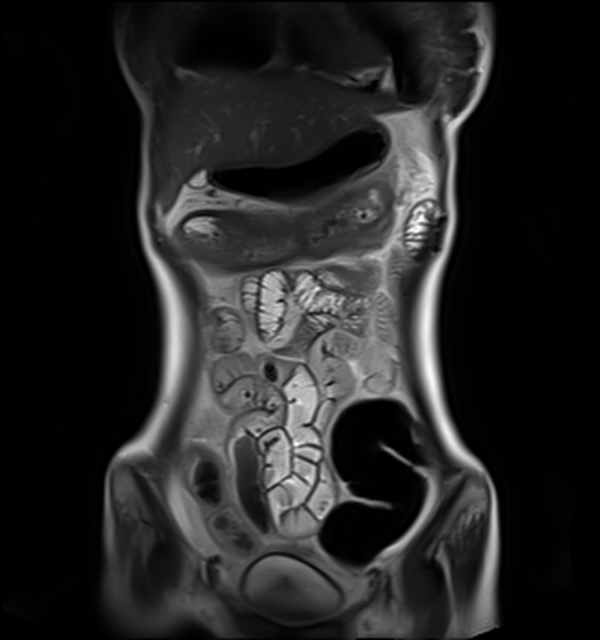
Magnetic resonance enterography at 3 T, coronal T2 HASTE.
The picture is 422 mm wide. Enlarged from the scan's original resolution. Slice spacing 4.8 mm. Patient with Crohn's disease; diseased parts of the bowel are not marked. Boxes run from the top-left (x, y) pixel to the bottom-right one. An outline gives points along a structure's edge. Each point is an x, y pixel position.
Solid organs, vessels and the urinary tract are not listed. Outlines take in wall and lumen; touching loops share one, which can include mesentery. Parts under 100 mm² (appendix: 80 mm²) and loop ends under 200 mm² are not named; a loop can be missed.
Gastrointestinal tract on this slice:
- Stomach: outline 370,120 383,124 391,138 383,163 367,175 346,181 309,203 286,205 250,199 222,191 208,181 208,170 214,166 295,164 321,152
- Small intestine: outline 362,264 375,264 379,268 381,279 375,291 389,298 389,329 385,335 380,335 372,327 365,338 365,347 391,364 393,385 385,393 372,393 362,387 362,378 358,375 353,391 335,404 321,439 325,463 331,468 339,491 337,503 319,524 319,529 303,539 284,539 273,531 264,533 248,519 240,505 236,466 226,453 226,440 234,416 218,405 210,387 210,370 218,357 212,349 212,312 216,306 231,306 237,310 245,326 245,339 239,349 248,354 275,356 276,350 287,346 292,339 304,312 290,295 283,327 271,341 260,341 254,320 240,307 242,278 261,274 270,268 313,272 326,266 357,268, minus the area inside outline 316,346 317,346 317,351 319,352 319,359 315,363 308,363 307,361 292,361 291,359 288,359 288,358 299,358 300,356 303,356 304,358 309,358 310,354 312,353 312,350; box (402, 200) to (433, 255)
- Cecum: box (178, 444) to (225, 509)
- Transverse colon: outline 384,174 391,178 391,185 397,192 397,213 389,237 373,249 330,255 295,265 226,273 196,255 176,235 178,222 192,210 225,208 240,212 307,214 335,202 348,192 359,192
- Sigmoid colon: outline 372,398 395,400 405,408 411,443 419,442 427,450 427,465 413,467 427,478 429,487 417,519 395,543 382,549 371,563 363,567 346,567 328,555 318,541 318,532 330,510 350,500 384,508 389,508 390,504 350,493 334,467 330,440 332,428 342,410 358,400, minus the area inside outline 380,442 383,442 384,444 387,444 387,445 389,446 389,447 391,448 394,452 397,452 400,456 403,456 403,457 405,458 408,462 411,462 413,465 410,465 409,463 406,463 403,459 398,459 397,457 394,457 393,455 390,455 389,453 386,453 386,452 384,451 381,447 380,447